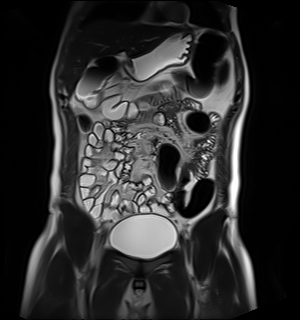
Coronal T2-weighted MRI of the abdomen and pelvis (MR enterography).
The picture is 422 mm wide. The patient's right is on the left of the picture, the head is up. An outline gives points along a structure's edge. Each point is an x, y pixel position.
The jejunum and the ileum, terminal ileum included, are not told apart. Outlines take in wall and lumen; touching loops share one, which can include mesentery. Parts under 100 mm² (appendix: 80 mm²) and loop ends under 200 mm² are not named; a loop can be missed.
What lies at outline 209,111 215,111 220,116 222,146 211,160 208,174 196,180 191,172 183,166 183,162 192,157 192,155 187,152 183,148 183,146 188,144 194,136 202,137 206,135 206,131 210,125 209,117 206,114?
Small intestine (jejunum and ileum).
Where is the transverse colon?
Outline 106,55 113,57 117,56 120,61 120,67 117,71 121,75 122,98 128,101 136,99 137,102 142,99 152,104 152,106 142,109 134,120 131,118 123,118 119,121 114,122 105,117 102,117 99,112 100,93 103,89 105,81 113,73 98,65 96,66 90,62; outline 208,30 218,32 227,37 228,47 225,56 216,66 214,81 208,94 204,97 196,97 183,92 173,81 171,74 172,71 183,70 188,71 191,75 193,74 191,61 197,39 203,32.
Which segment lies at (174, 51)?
Stomach.
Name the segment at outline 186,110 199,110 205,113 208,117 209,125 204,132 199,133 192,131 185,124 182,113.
Sigmoid colon.
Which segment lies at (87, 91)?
Ascending colon.
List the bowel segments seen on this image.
This slice shows the stomach on both sides of the midline, the small intestine (jejunum and ileum) on both sides of the midline, the ascending colon on the patient's right, the transverse colon on both sides of the midline, the descending colon on the patient's left and the sigmoid colon.